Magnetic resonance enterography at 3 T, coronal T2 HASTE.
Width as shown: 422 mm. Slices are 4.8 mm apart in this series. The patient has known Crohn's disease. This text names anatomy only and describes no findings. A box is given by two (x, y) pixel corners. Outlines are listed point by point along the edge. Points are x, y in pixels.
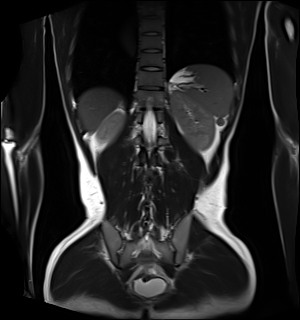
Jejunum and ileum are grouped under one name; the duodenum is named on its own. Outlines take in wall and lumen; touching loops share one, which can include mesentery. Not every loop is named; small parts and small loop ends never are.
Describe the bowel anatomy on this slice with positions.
Seen on this image: the stomach on the left side and the rectum.
The stomach occupies box (169, 68)-(196, 88).
The rectum occupies box (132, 268)-(168, 299).